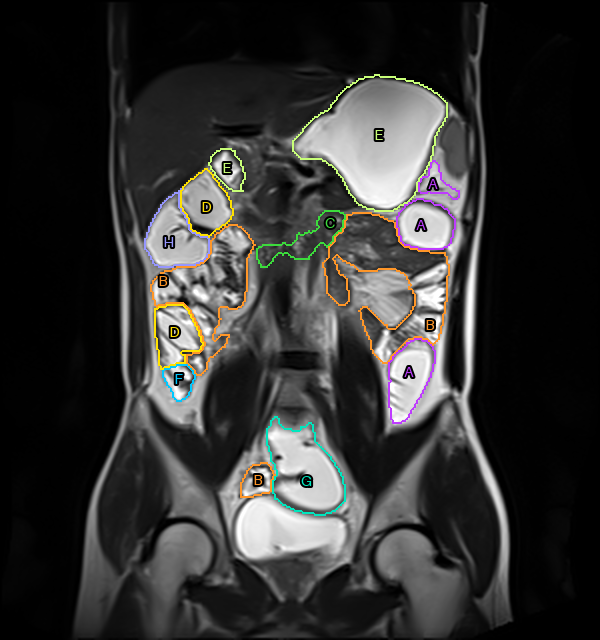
Magnetic resonance enterography at 3 T, coronal T2 HASTE, with lettered outlines.
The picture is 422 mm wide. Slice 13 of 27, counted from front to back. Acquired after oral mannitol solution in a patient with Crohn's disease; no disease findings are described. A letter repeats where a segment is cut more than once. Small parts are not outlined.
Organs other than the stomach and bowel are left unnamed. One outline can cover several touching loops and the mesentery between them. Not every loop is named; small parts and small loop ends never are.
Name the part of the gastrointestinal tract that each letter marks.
A: descending colon
B: small intestine (jejunum and ileum)
C: duodenum
D: ascending colon
E: stomach
F: cecum
G: sigmoid colon
H: transverse colon